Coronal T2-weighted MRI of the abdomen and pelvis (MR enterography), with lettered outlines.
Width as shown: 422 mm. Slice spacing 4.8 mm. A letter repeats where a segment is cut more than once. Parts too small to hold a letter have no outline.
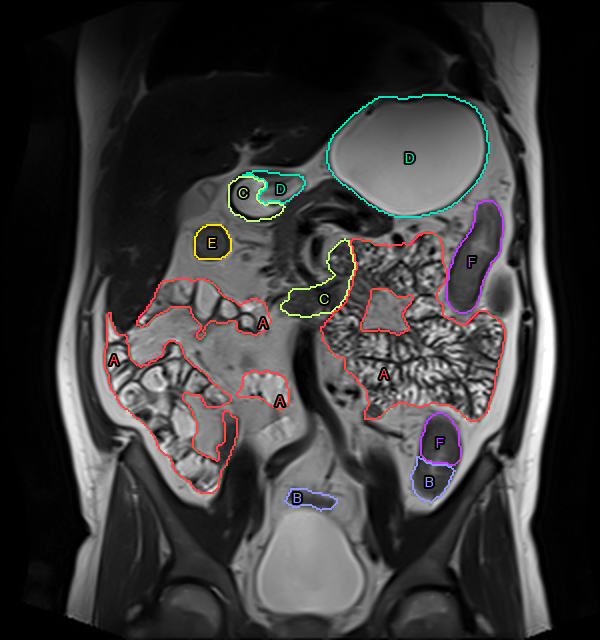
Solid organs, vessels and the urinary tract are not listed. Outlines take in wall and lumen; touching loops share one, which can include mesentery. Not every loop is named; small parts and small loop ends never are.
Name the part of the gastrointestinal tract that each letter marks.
A: small intestine
B: sigmoid colon
C: duodenum
D: stomach
E: ascending colon
F: descending colon